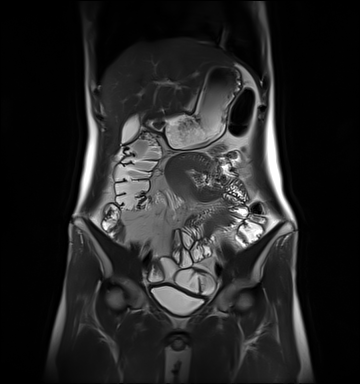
MR enterography, coronal T2-weighted HASTE.
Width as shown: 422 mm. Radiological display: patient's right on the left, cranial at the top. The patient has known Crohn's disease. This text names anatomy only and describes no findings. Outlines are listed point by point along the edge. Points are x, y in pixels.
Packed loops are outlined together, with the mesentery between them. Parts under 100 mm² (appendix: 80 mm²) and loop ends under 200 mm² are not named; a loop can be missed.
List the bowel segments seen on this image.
This slice shows the stomach on both sides, the jejunum/ileum on both sides, the transverse colon on both sides, the descending colon on the left side and the sigmoid colon.
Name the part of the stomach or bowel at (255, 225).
Descending colon.
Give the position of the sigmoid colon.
Outline (197, 262) (206, 265) (212, 271) (216, 280) (216, 288) (210, 295) (191, 292) (179, 286) (173, 280) (178, 270) (190, 268).
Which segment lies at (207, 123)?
Stomach.
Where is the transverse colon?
Outline (143, 131) (153, 135) (162, 149) (162, 157) (152, 172) (149, 179) (150, 187) (144, 196) (155, 196) (157, 191) (168, 188) (180, 199) (180, 207) (161, 202) (154, 203) (146, 209) (126, 212) (115, 202) (114, 182) (112, 178) (113, 168) (116, 163) (114, 156) (122, 145) (132, 141); outline (243, 147) (245, 148) (245, 150) (241, 153) (242, 162) (239, 165) (232, 168) (225, 166) (216, 167) (217, 176) (222, 183) (221, 187) (215, 183) (207, 186) (195, 186) (192, 183) (192, 169) (196, 170) (199, 173) (205, 173) (208, 176) (210, 169) (218, 160) (216, 158) (219, 155) (227, 154) (229, 151) (234, 150) (239, 151); outline (244, 88) (250, 88) (253, 91) (254, 102) (247, 131) (241, 136) (235, 136) (228, 129) (229, 116) (232, 106).
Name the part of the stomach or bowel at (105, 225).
Jejunum/ileum.